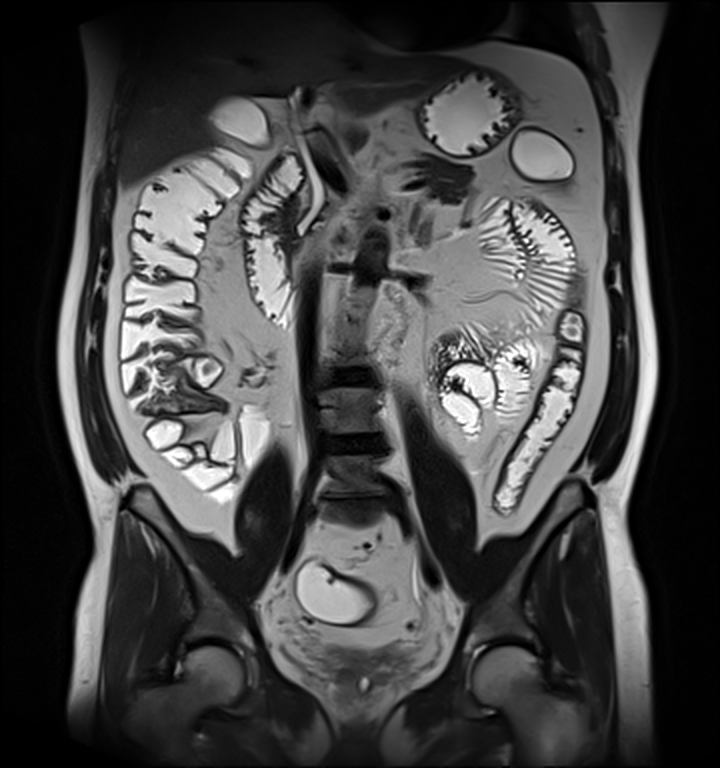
Bowel MRI (enterography), T2-weighted, coronal plane.
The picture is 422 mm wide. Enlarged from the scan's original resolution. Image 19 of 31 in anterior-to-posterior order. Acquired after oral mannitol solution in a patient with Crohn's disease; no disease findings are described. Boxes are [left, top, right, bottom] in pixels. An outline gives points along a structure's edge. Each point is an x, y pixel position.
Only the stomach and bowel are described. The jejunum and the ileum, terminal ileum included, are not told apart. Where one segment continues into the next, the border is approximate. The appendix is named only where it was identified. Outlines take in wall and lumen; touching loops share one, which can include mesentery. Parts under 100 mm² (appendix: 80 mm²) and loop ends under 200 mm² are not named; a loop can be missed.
The slice passes through the stomach on the left side, the duodenum on the right side, the small intestine on both sides, the appendix on the right side, the cecum on the right side, the ascending colon on the right side, the descending colon on the left side, the sigmoid colon on both sides and the rectum.
Stomach: box [414, 66, 521, 157].
The duodenum is seen at outline 284,142 297,150 305,166 305,181 297,197 275,220 275,231 287,252 295,294 291,331 282,331 262,317 250,299 242,271 238,227 240,204.
Small intestine, 3 separate parts: outline 242,404 257,406 265,414 269,422 269,437 255,465 248,469 242,463 242,438 238,424 235,424 235,459 225,480 237,486 237,495 231,503 218,505 194,489 179,471 158,457 156,450 140,433 144,420 154,414 171,414 189,424 189,429 179,438 184,446 200,440 209,442 226,418 236,423 236,414; outline 198,352 215,354 223,362 223,377 211,387 202,387 190,377 185,367 178,365 180,358; outline 496,190 525,194 538,206 563,216 573,234 575,273 565,301 557,304 549,323 539,332 537,385 527,397 523,396 523,403 509,410 509,417 501,411 490,413 481,424 479,441 460,443 456,428 444,419 444,408 426,381 426,370 436,338 454,322 472,318 503,320 516,307 516,294 506,276 478,255 474,216 466,213 466,208 471,210.
The appendix lies at outline 168,366 181,368 189,374 194,384 207,388 231,402 231,413 222,415 213,405 196,399 191,393 184,393 180,389 178,376 166,371.
The cecum is seen at outline 142,354 151,356 153,365 162,372 177,376 179,389 184,394 191,394 196,400 213,406 215,411 176,413 160,409 151,417 138,415 132,404 122,397 118,362.
The ascending colon lies at outline 212,146 241,152 251,160 253,175 245,189 211,220 205,230 205,245 197,254 199,271 193,281 199,288 197,303 203,310 199,327 205,334 205,343 172,359 165,371 156,367 147,353 120,361 122,280 130,271 126,234 132,227 130,218 136,211 138,196 174,162.
The descending colon lies in 2 separate regions: box [508, 124, 575, 185]; outline 576,274 583,276 585,288 583,307 577,310 587,320 583,381 573,417 555,437 548,437 526,418 558,357 556,322 564,310 570,309 568,292.
The sigmoid colon appears in 2 parts: box [292, 556, 379, 629]; outline 526,422 553,438 553,443 531,476 517,507 507,517 502,517 490,511 492,484 502,460 514,447 518,432.
The rectum occupies outline 360,710 364,720 375,720 375,727 365,735 354,735 351,739 344,739 340,722 349,722.